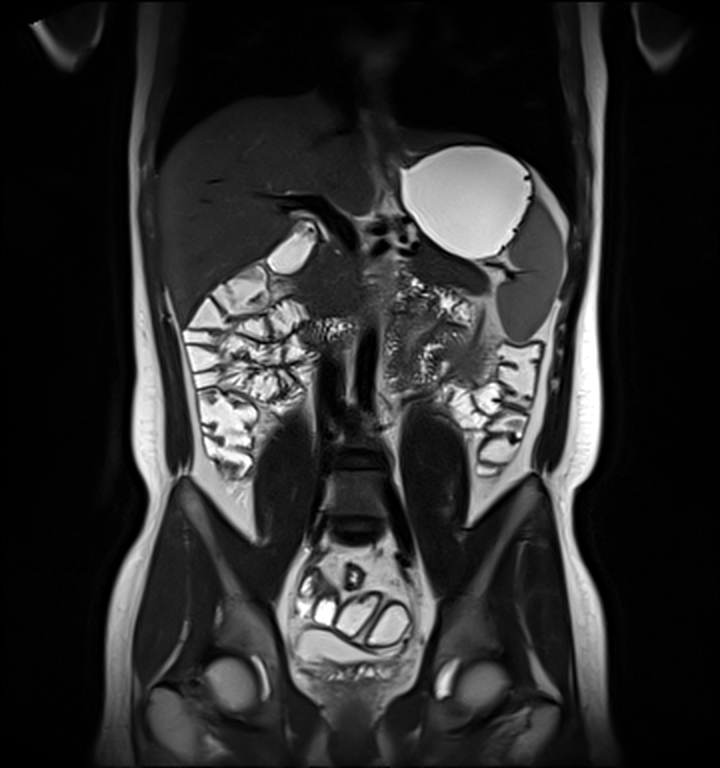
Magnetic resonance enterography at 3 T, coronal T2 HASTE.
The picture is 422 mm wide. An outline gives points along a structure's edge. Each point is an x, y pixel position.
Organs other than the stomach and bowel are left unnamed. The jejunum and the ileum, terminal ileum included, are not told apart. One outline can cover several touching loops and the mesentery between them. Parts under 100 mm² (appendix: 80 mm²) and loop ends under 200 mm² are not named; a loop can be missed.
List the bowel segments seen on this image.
This slice shows the stomach to the left of the midline, the duodenum, the small bowel on both sides of the midline, the cecum to the right of the midline, the ascending colon to the right of the midline, the transverse colon to the right of the midline, the descending colon to the left of the midline and the sigmoid colon.
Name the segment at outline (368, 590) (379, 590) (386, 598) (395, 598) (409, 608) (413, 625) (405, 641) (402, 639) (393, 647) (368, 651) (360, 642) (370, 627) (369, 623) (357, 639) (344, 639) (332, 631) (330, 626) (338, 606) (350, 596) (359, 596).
Sigmoid colon.
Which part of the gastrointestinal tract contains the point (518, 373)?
Descending colon.
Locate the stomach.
Outline (456, 142) (493, 144) (515, 154) (529, 168) (535, 184) (533, 203) (513, 241) (499, 255) (483, 261) (466, 261) (432, 245) (396, 199) (398, 166).